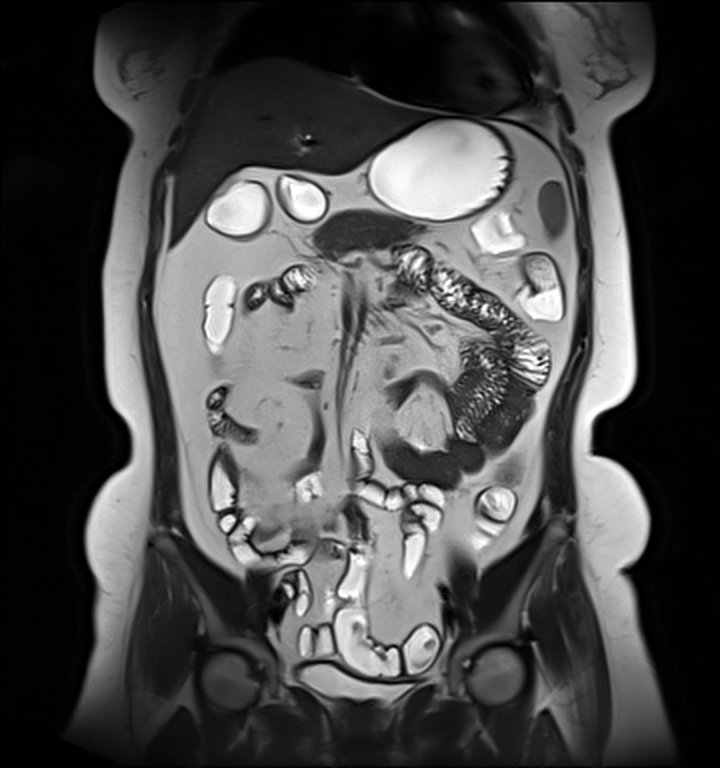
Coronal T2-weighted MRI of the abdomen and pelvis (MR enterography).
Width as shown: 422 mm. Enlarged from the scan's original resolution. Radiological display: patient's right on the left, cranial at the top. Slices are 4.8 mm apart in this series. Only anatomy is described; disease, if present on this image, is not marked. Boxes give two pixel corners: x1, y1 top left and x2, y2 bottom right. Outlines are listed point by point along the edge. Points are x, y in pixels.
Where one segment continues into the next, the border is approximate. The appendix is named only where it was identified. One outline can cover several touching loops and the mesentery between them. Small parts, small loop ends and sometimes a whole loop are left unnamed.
Bowel segments:
- Stomach: box x1=364 y1=116 x2=517 y2=223
- Duodenum: box x1=274 y1=172 x2=331 y2=223; box x1=368 y1=302 x2=399 y2=337; outline 422,250 429,250 433,258 431,287 427,293 421,294 427,302 425,311 414,317 400,311 402,306 412,304 388,295 386,284 397,278
- Small intestine: outline 218,384 231,384 231,393 225,398 225,409 242,424 259,430 257,445 232,443 208,429 206,396; outline 222,444 227,446 237,464 235,503 243,510 244,516 259,516 259,525 249,541 260,552 283,550 292,540 309,540 319,546 324,538 339,538 347,546 343,557 318,559 314,555 309,563 301,566 309,576 313,592 313,605 303,617 296,615 294,600 288,599 279,587 270,591 267,575 246,571 226,549 226,534 216,523 218,516 208,509 210,464; box x1=242 y1=262 x2=315 y2=311; outline 310,366 323,368 319,409 327,428 327,451 319,466 323,497 316,497 315,501 300,501 294,495 286,472 310,449 312,414 300,390 288,378; box x1=296 y1=622 x2=333 y2=657; outline 444,268 457,270 505,302 526,326 549,342 553,365 547,383 535,394 535,419 521,428 505,455 490,457 479,475 466,475 459,489 445,492 445,525 431,532 425,557 415,577 408,579 402,573 398,514 350,497 350,432 352,428 361,428 371,446 372,432 395,426 395,431 422,454 446,449 444,440 454,433 452,416 433,387 416,387 401,409 394,409 386,399 388,382 416,370 439,370 453,386 462,369 458,340 479,338 494,343 494,336 487,329 452,317 430,299 432,272, not counting the area inside outline 372,452 375,452 375,455 385,466 385,469 392,476 395,476 398,480 401,481 396,481 391,485 386,485 386,482 383,479 376,477 374,475 376,473 376,460 374,459 374,454; outline 404,246 423,249 415,254 415,257 405,266 403,271 398,271 394,248 403,248
- Transverse colon: box x1=202 y1=274 x2=237 y2=357; box x1=204 y1=178 x2=271 y2=239
- Descending colon: box x1=470 y1=210 x2=525 y2=253; box x1=496 y1=454 x2=521 y2=485; box x1=512 y1=252 x2=567 y2=323
- Sigmoid colon: outline 344,498 351,498 365,510 367,537 373,540 367,594 369,635 376,642 397,644 418,622 431,622 441,632 443,649 437,663 417,675 374,679 332,653 332,618 342,599 334,588 344,571 348,551 344,543 348,543 348,528 340,513; box x1=470 y1=484 x2=517 y2=551